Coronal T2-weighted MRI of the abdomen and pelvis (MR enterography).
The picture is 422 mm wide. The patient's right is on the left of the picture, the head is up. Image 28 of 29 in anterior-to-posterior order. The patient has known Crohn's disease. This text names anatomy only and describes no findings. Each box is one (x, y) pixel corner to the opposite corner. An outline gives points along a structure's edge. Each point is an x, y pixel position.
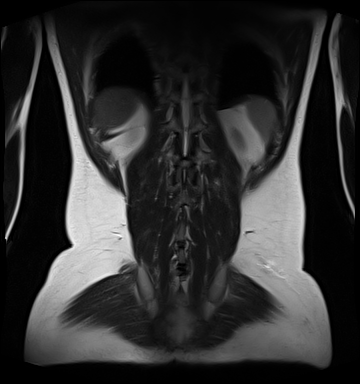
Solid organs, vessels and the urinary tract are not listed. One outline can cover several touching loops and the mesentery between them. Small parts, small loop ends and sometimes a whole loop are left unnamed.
This image shows no part of the stomach, small intestine, colon or rectum.